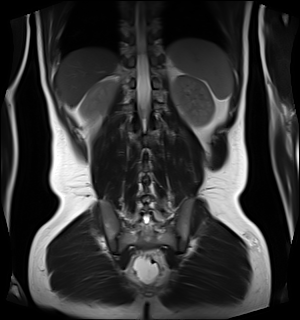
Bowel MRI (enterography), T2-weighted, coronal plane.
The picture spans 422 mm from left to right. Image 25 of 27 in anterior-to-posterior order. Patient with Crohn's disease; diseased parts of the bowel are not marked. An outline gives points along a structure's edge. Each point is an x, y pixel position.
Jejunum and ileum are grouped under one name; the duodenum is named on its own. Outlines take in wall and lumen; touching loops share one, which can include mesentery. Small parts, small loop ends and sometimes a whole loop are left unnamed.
Stomach and bowel:
- Rectum: outline (139, 255) (150, 255) (159, 265) (160, 274) (151, 285) (141, 283) (134, 274) (132, 262) (134, 258)